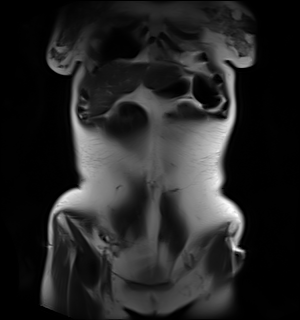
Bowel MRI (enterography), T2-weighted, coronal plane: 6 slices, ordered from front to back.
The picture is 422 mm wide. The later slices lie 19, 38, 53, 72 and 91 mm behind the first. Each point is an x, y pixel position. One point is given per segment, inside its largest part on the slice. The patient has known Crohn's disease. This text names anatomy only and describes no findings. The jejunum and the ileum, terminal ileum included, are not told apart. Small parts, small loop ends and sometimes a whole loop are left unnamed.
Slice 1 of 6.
Stomach (180, 88), small intestine (jejunum and ileum) (108, 237), transverse colon (205, 93).
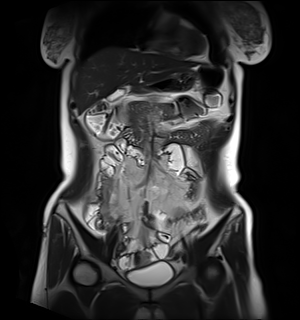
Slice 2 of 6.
Stomach (184, 82), small intestine (jejunum and ileum) (92, 209), transverse colon (185, 108), sigmoid colon (174, 253).
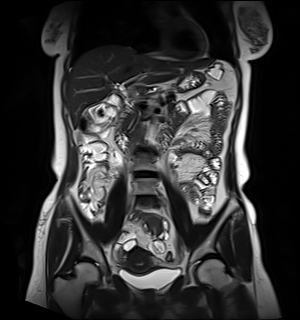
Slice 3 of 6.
Stomach (191, 80), duodenum (180, 113), small intestine (jejunum and ileum) (216, 164), cecum (91, 195), ascending colon (95, 122), transverse colon (201, 104), sigmoid colon (205, 210).
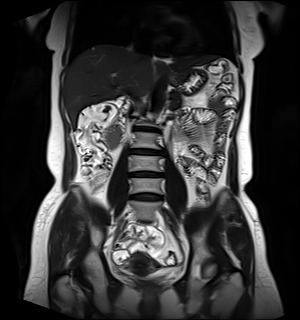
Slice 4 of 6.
Stomach (190, 81), duodenum (121, 122), small intestine (jejunum and ileum) (199, 173), cecum (97, 169), ascending colon (87, 136), transverse colon (222, 67), descending colon (226, 83), sigmoid colon (171, 260).
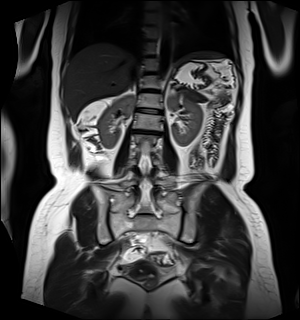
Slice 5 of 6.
Stomach (191, 75), small intestine (jejunum and ileum) (208, 140), ascending colon (87, 120), transverse colon (216, 64), descending colon (225, 72), sigmoid colon (163, 259), rectum (152, 283).
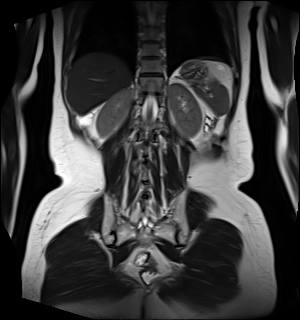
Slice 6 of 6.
Stomach (192, 70), ascending colon (86, 120), descending colon (209, 122), rectum (149, 274).
In order along the tract: stomach on slices 1, 2, 3, 4, 5 and 6; duodenum on slices 3 and 4; small intestine (jejunum and ileum) on slices 1, 2, 3, 4 and 5; cecum on slices 3 and 4; ascending colon on slices 3, 4, 5 and 6; transverse colon on slices 1, 2, 3, 4 and 5; descending colon on slices 4, 5 and 6; sigmoid colon on slices 2, 3, 4 and 5; rectum on slices 5 and 6.